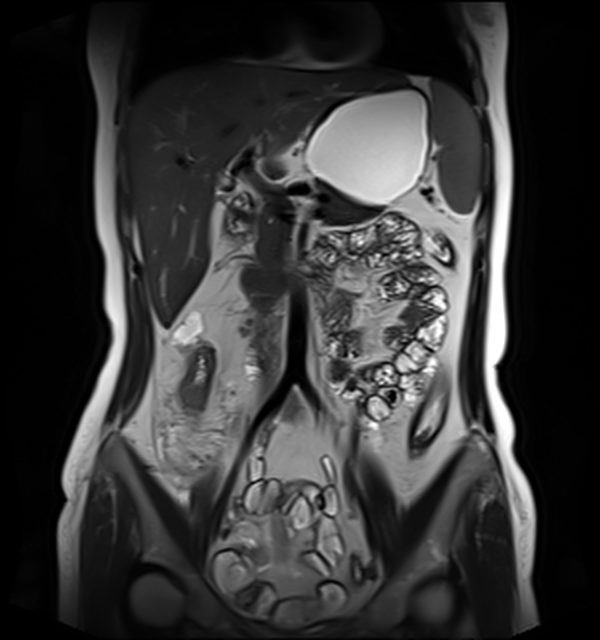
Bowel MRI (enterography), T2-weighted, coronal plane.
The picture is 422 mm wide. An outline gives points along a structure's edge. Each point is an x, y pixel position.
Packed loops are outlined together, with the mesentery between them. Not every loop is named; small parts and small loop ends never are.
Seen on this image: the stomach on both sides of the midline, the duodenum, the small intestine on both sides of the midline, the ascending colon to the right of the midline, the transverse colon on both sides of the midline, the descending colon to the left of the midline and the sigmoid colon to the left of the midline.
Stomach, 2 separate parts: outline (232, 200) (244, 210) (253, 208) (251, 231) (241, 239) (230, 239) (220, 231) (224, 212); outline (400, 86) (415, 86) (423, 90) (429, 100) (431, 149) (425, 171) (411, 191) (385, 207) (366, 207) (336, 193) (306, 171) (302, 161) (306, 136) (332, 104) (350, 96).
Duodenum, 3 separate parts: outline (240, 192) (247, 192) (251, 196) (253, 207) (244, 209) (234, 203) (234, 198); outline (260, 318) (283, 318) (281, 331) (285, 345) (273, 357) (266, 353) (268, 326); outline (324, 232) (335, 232) (339, 259) (331, 272) (331, 291) (325, 296) (325, 307) (318, 311) (300, 268) (316, 236).
The small intestine lies in 3 separate regions: outline (272, 422) (275, 427) (263, 452) (265, 477) (277, 478) (284, 484) (311, 480) (323, 486) (326, 474) (320, 458) (329, 456) (335, 468) (335, 487) (339, 494) (335, 521) (345, 542) (345, 553) (331, 574) (347, 590) (345, 605) (335, 611) (324, 611) (315, 623) (297, 629) (280, 627) (246, 615) (234, 605) (231, 597) (222, 597) (210, 581) (210, 554) (230, 545) (224, 538) (238, 520) (253, 518) (263, 528) (269, 565) (263, 571) (252, 569) (251, 579) (271, 582) (280, 596) (316, 597) (316, 584) (322, 576) (298, 559) (300, 552) (308, 547) (304, 543) (304, 534) (295, 536) (293, 561) (276, 563) (272, 553) (270, 512) (263, 515) (240, 513) (235, 517) (232, 513) (234, 498) (246, 485) (246, 458) (258, 443) (256, 438) (262, 433) (262, 428); outline (254, 336) (261, 340) (269, 370) (261, 383) (250, 381) (242, 369) (242, 358); outline (386, 212) (399, 212) (419, 226) (423, 248) (421, 259) (439, 272) (449, 309) (445, 314) (447, 331) (435, 354) (437, 369) (423, 395) (411, 407) (400, 403) (379, 424) (379, 429) (372, 431) (360, 425) (358, 408) (344, 401) (330, 385) (330, 360) (326, 355) (322, 312) (326, 307) (326, 296) (332, 290) (339, 288) (353, 296) (349, 327) (363, 326) (365, 337) (361, 340) (361, 353) (349, 362) (352, 374) (364, 366) (389, 362) (394, 357) (394, 350) (384, 345) (382, 336) (388, 326) (402, 323) (398, 316) (408, 305) (408, 300) (380, 297) (378, 280) (387, 269) (352, 273) (349, 263) (340, 261) (336, 265) (340, 259) (336, 230) (347, 232) (367, 226), excluding the area inside outline (360, 380) (366, 384) (373, 384) (373, 391) (368, 393) (360, 385).
Ascending colon: outline (202, 342) (211, 344) (215, 350) (215, 371) (205, 409) (190, 413) (178, 397) (178, 384) (188, 367) (188, 356) (182, 350).
Transverse colon, 2 separate parts: outline (192, 310) (197, 310) (203, 316) (203, 341) (180, 349) (172, 343) (172, 332); outline (436, 230) (443, 232) (451, 242) (455, 250) (455, 267) (442, 265) (428, 251) (426, 234) (433, 234).
The descending colon occupies outline (444, 362) (451, 374) (447, 423) (437, 443) (428, 447) (421, 457) (412, 459) (408, 455) (410, 420) (418, 404) (424, 401) (436, 372).
The sigmoid colon occupies outline (350, 552) (352, 554) (355, 552) (358, 556) (361, 554) (365, 560) (365, 581) (363, 582) (365, 587) (363, 589) (356, 587) (350, 581) (350, 558) (348, 557).